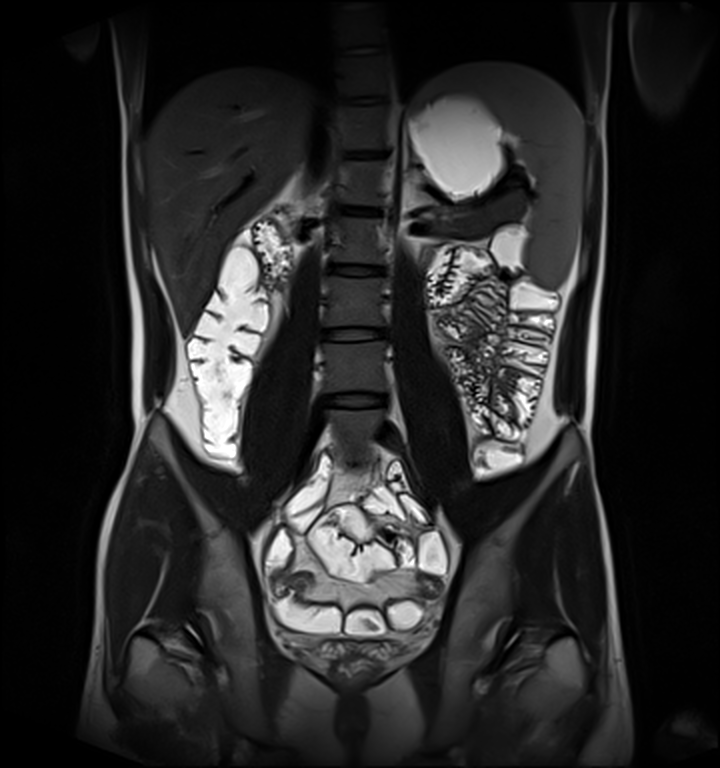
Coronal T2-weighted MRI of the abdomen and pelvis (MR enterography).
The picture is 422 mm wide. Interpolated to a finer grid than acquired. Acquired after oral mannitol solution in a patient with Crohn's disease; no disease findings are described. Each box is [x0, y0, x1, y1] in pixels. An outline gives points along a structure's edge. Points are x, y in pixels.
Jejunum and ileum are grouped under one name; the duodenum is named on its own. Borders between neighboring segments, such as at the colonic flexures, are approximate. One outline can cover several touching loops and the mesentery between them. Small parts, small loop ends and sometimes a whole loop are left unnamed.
The stomach occupies box [406, 90, 505, 203].
Duodenum: box [248, 206, 293, 305].
Small intestine, 3 separate parts: outline 276,524 289,528 293,534 295,555 291,569 311,574 311,581 297,588 298,600 323,600 349,610 358,602 381,608 388,600 409,598 423,610 423,621 415,629 386,629 383,635 332,635 323,631 302,635 289,627 280,627 274,619 262,573 264,542; outline 340,498 357,502 371,516 373,533 380,538 384,522 395,526 412,542 418,541 414,532 422,524 441,532 445,573 437,576 441,587 435,601 420,597 415,569 384,571 367,583 350,583 320,565 306,534 312,522; outline 442,242 487,252 506,284 516,276 531,276 555,288 561,296 553,353 535,406 533,431 523,441 498,441 480,433 472,423 472,406 464,401 454,383 444,355 448,340 436,329 424,295 424,270 430,248, excluding the area inside outline 492,362 501,362 501,365 492,365 491,369 488,369 488,364.
Ascending colon: outline 224,258 245,270 271,306 267,331 253,358 253,379 243,398 237,455 227,463 216,461 204,451 198,402 184,357 184,342 216,285.
The transverse colon occupies outline 242,230 249,234 249,245 259,268 257,283 235,261 224,257 232,240.
The descending colon is seen at outline 504,224 519,224 529,232 523,252 525,273 509,281 496,271 486,251 492,234.
The sigmoid colon lies in 3 separate regions: outline 322,450 329,450 335,456 327,509 300,535 282,521 280,508 302,483 302,478; outline 394,460 401,466 413,499 425,508 423,521 404,521 389,513 372,515 360,503 360,494 378,485 374,482 388,487 388,470; box [470, 436, 525, 479].
Rectum: box [332, 656, 383, 677].